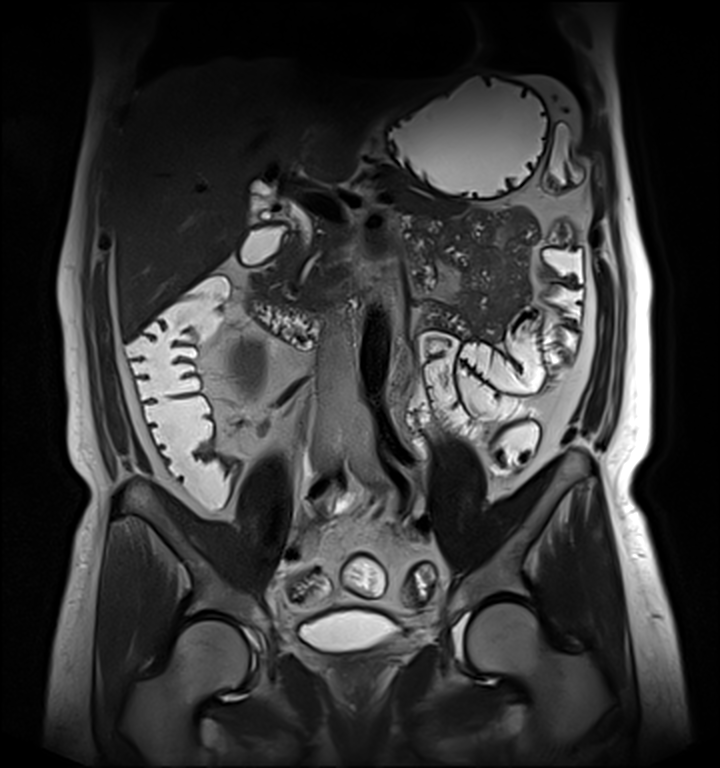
Magnetic resonance enterography at 3 T, coronal T2 HASTE.
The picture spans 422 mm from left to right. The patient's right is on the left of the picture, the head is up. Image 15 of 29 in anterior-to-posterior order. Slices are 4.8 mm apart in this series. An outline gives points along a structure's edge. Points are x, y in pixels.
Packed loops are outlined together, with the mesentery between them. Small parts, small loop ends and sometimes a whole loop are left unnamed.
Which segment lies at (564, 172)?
Transverse colon.
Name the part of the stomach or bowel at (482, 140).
Stomach.
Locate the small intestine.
Outline 348,468 355,470 365,492 363,505 331,525 314,525 300,533 300,502 307,500 315,504 332,490 341,492 346,487; outline 514,204 531,206 543,228 541,239 529,250 533,256 529,293 542,314 550,308 557,314 553,329 561,348 561,369 548,375 537,393 530,393 523,404 524,408 539,410 537,419 522,415 502,423 485,447 472,447 442,433 434,421 425,428 433,455 429,461 422,461 410,443 404,421 412,387 410,340 414,339 414,324 424,307 420,298 453,302 462,289 462,270 450,267 439,257 434,259 420,236 411,227 402,227 400,220 410,212 447,220 472,208 495,212.
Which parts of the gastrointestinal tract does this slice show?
This slice shows the stomach, the duodenum on both sides of the midline, the small intestine on both sides of the midline, the cecum to the right of the midline, the ascending colon to the right of the midline, the transverse colon on both sides of the midline, the descending colon to the left of the midline and the sigmoid colon on both sides of the midline.